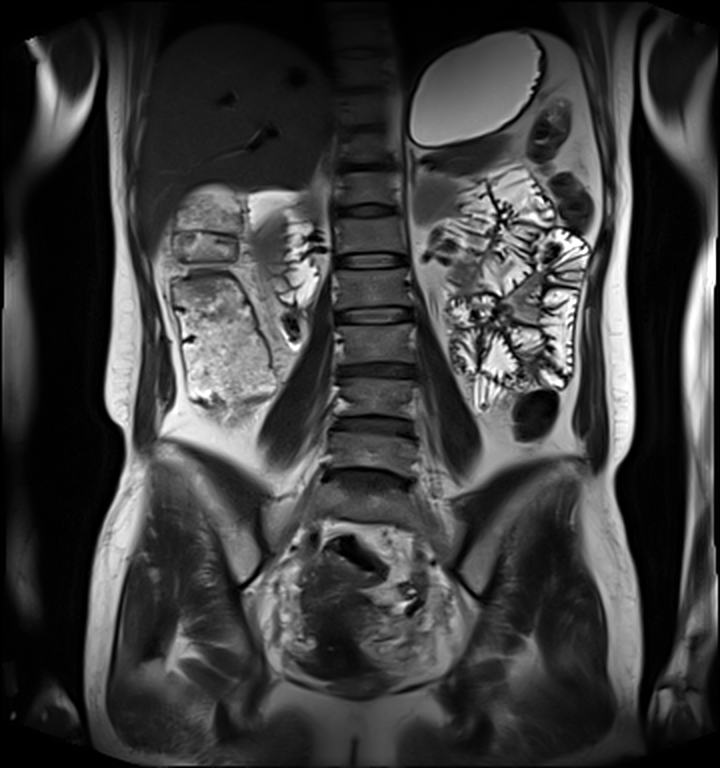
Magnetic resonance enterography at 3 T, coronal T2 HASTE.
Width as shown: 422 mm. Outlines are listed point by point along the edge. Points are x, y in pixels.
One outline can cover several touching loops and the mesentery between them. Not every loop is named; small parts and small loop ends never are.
The slice passes through the stomach on the left side, the duodenum on the right side, the small intestine on both sides, the ascending colon on the right side, the descending colon on the left side, the sigmoid colon and the rectum.
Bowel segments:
- Stomach: outline 502,28 531,32 547,54 543,83 525,113 509,127 477,141 441,149 414,145 406,133 406,106 426,64 450,46
- Duodenum: outline 262,190 291,194 299,211 315,224 311,253 319,264 321,281 305,315 274,293 278,264 284,251 282,220 270,217 257,229 250,229 246,223 244,202 250,194
- Small intestine: outline 282,304 299,310 299,337 303,342 299,351 292,351 282,335 278,313; outline 508,164 523,166 533,174 553,202 559,221 589,244 591,257 579,296 575,371 569,383 561,391 536,383 499,405 478,411 472,403 470,382 456,373 448,351 450,326 444,308 448,282 460,267 458,260 462,256 446,237 444,222 456,213 462,188
- Ascending colon: outline 202,184 225,188 237,202 239,249 223,263 255,304 259,327 273,348 277,378 273,395 244,413 233,427 220,425 188,399 182,338 176,331 168,297 168,280 188,271 188,264 176,261 168,251 174,212
- Descending colon: outline 532,390 557,392 561,400 559,415 545,437 520,443 512,437 510,414 516,398; outline 560,100 569,102 571,131 555,150 549,162 551,173 546,175 528,153 528,136 540,110; outline 562,172 577,176 589,190 593,217 591,227 585,233 572,233 558,213 560,196 550,189 550,180
- Sigmoid colon: outline 342,532 355,534 359,549 366,556 371,554 385,564 387,573 383,585 364,587 326,567 326,552 322,551 324,542
- Rectum: outline 382,678 395,678 395,681 393,685 365,697 344,697 334,691 336,686